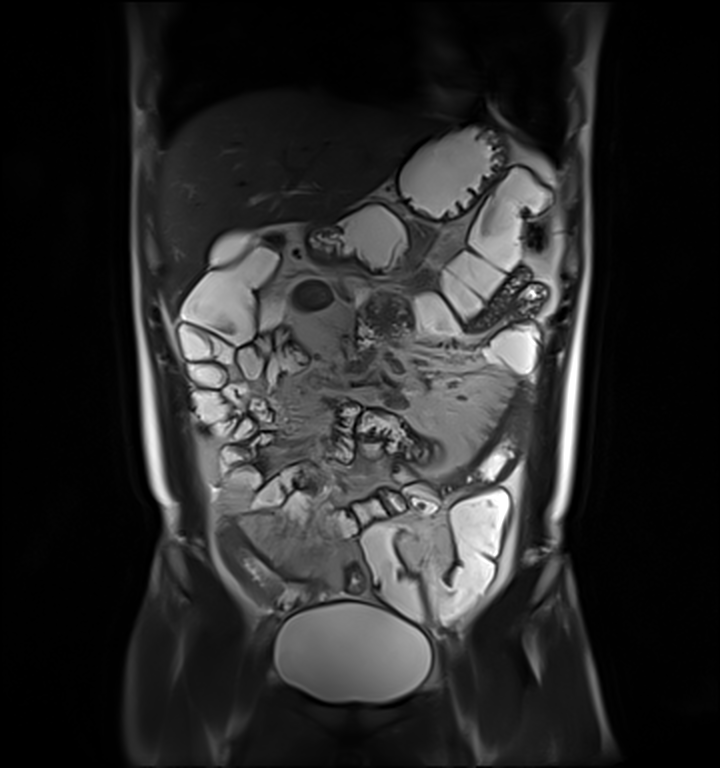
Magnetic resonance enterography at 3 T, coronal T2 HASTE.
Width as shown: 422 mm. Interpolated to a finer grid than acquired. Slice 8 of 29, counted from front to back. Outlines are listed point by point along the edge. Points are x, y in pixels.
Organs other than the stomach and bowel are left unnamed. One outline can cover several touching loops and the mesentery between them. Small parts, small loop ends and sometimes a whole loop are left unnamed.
This slice shows the stomach on both sides, the small intestine on both sides, the transverse colon on both sides, the descending colon on the left side and the sigmoid colon.
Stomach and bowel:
- Stomach: outline (364, 202) (383, 202) (407, 222) (409, 251) (403, 261) (381, 275) (366, 271) (355, 261) (314, 263) (304, 251) (306, 230) (314, 224) (331, 222); outline (464, 120) (491, 120) (503, 128) (509, 144) (507, 169) (473, 209) (459, 219) (447, 223) (424, 221) (400, 201) (394, 183) (396, 172) (418, 142)
- Small intestine: outline (178, 322) (205, 330) (234, 346) (243, 346) (258, 334) (285, 324) (309, 352) (311, 361) (305, 369) (286, 375) (273, 391) (257, 388) (275, 410) (275, 423) (289, 442) (287, 455) (275, 464) (275, 469) (294, 458) (309, 458) (321, 468) (329, 486) (327, 503) (313, 510) (307, 525) (294, 525) (279, 511) (250, 511) (250, 494) (222, 481) (218, 471) (222, 440) (190, 409) (184, 360) (174, 333); outline (222, 516) (237, 518) (253, 545) (286, 576) (323, 580) (333, 592) (333, 599) (295, 611) (274, 611) (258, 605) (220, 559) (216, 528); outline (306, 280) (321, 280) (333, 290) (333, 301) (325, 309) (304, 313) (290, 303) (292, 288); outline (522, 264) (549, 286) (551, 295) (537, 316) (543, 343) (533, 376) (529, 431) (513, 473) (497, 487) (460, 489) (448, 495) (431, 517) (408, 511) (393, 521) (378, 521) (366, 527) (355, 539) (338, 537) (328, 521) (328, 506) (345, 506) (382, 484) (391, 486) (392, 482) (381, 467) (362, 471) (324, 457) (324, 440) (334, 421) (336, 404) (351, 398) (364, 406) (397, 412) (416, 432) (441, 442) (445, 448) (443, 463) (421, 472) (432, 482) (465, 466) (496, 425) (516, 387) (516, 378) (507, 369) (482, 359) (481, 335) (464, 332) (478, 321) (490, 300); outline (350, 562) (359, 562) (367, 570) (369, 585) (361, 595) (348, 595) (342, 591) (342, 570); outline (380, 290) (407, 300) (415, 335) (410, 333) (393, 345) (382, 343) (369, 359) (362, 359) (354, 347) (354, 316) (362, 302); outline (408, 222) (419, 222) (435, 230) (435, 237) (429, 242) (423, 261) (417, 267) (412, 267) (408, 263) (408, 258) (410, 257) (410, 232) (406, 229); outline (424, 268) (433, 274) (433, 281) (427, 287) (414, 289) (410, 280) (418, 270)
- Transverse colon: outline (268, 230) (279, 230) (287, 236) (278, 276) (297, 274) (304, 268) (319, 274) (287, 288) (281, 321) (269, 331) (258, 331) (243, 345) (228, 343) (205, 329) (182, 323) (178, 319) (178, 304) (198, 278) (212, 268) (235, 264); outline (512, 164) (531, 166) (551, 186) (551, 199) (535, 210) (525, 228) (525, 259) (467, 331) (445, 341) (420, 339) (412, 329) (407, 297) (383, 289) (370, 291) (354, 309) (336, 293) (342, 272) (355, 272) (368, 280) (407, 282) (416, 294) (435, 288) (444, 262) (464, 245) (468, 224) (478, 206)
- Descending colon: outline (498, 486) (511, 496) (511, 523) (501, 557) (495, 560) (499, 566) (497, 577) (457, 625) (442, 629) (442, 582) (456, 565) (446, 510) (462, 496); outline (552, 188) (555, 199) (547, 212) (551, 239) (545, 251) (532, 253) (526, 243) (526, 228) (536, 210) (552, 199)
- Sigmoid colon: outline (378, 522) (403, 522) (415, 530) (415, 539) (402, 533) (395, 541) (399, 561) (412, 574) (425, 578) (425, 611) (431, 625) (416, 625) (400, 617) (372, 595) (360, 536)